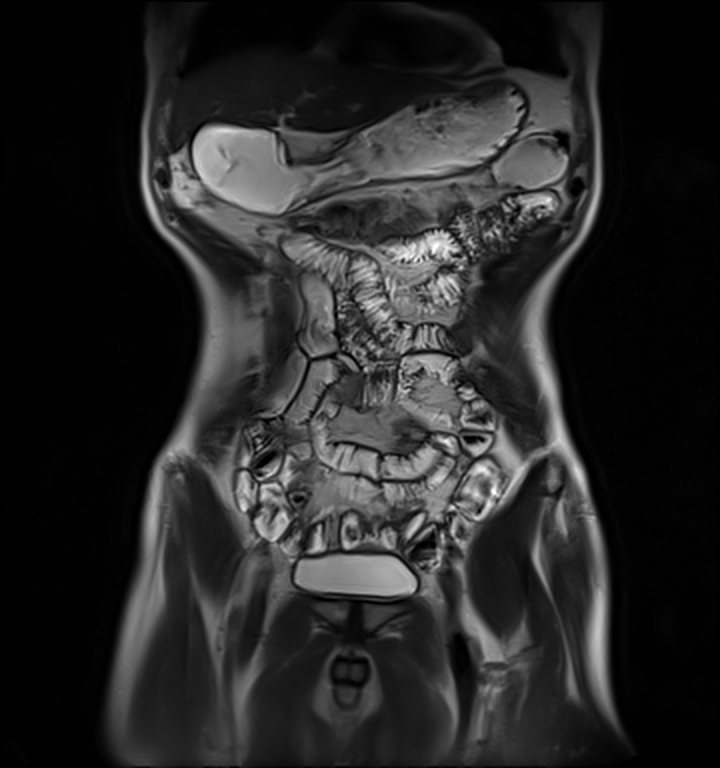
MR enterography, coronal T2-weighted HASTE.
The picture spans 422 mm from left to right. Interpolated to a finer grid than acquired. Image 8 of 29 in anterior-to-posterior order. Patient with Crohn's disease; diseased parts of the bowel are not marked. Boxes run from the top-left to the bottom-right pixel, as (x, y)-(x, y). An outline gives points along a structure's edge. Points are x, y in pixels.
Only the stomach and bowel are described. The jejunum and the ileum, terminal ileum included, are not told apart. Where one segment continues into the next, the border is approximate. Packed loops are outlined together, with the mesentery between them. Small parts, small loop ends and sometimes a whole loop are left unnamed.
This slice shows the stomach on both sides of the midline, the jejunum/ileum on both sides of the midline, the transverse colon on both sides of the midline and the sigmoid colon on the patient's left.
The stomach lies at outline (490, 78) (507, 78) (521, 86) (529, 98) (529, 115) (525, 127) (507, 149) (483, 169) (465, 175) (342, 189) (283, 217) (262, 217) (212, 201) (190, 167) (190, 136) (200, 124) (210, 120) (273, 128) (287, 142) (294, 160) (307, 160) (333, 150) (350, 132) (406, 102) (436, 92) (459, 92).
Jejunum/ileum: outline (538, 190) (555, 190) (559, 194) (555, 213) (503, 253) (484, 259) (473, 270) (465, 290) (467, 303) (479, 316) (471, 355) (489, 366) (487, 395) (499, 420) (489, 453) (474, 459) (453, 489) (451, 485) (442, 485) (425, 492) (427, 511) (410, 515) (397, 528) (401, 538) (399, 553) (360, 551) (288, 559) (275, 545) (256, 537) (248, 516) (234, 503) (232, 474) (242, 426) (256, 413) (264, 397) (264, 374) (268, 369) (266, 344) (272, 339) (272, 326) (262, 313) (258, 272) (270, 266) (262, 259) (262, 252) (271, 248) (287, 262) (278, 242) (288, 236) (305, 236) (369, 252) (378, 240) (417, 236) (442, 228) (453, 230) (487, 212) (502, 198), excluding the area inside outline (404, 290) (421, 292) (421, 319) (415, 323) (402, 319) (394, 309) (394, 298), outline (428, 374) (453, 390) (457, 400) (457, 409) (453, 413) (445, 407) (428, 409) (412, 395) (416, 382), outline (394, 402) (403, 402) (403, 409) (410, 416) (439, 422) (447, 431) (428, 427) (429, 439) (417, 453) (380, 451) (363, 443) (330, 437) (328, 424) (344, 406) (356, 412) (371, 412) and outline (312, 466) (322, 476) (339, 476) (343, 497) (357, 507) (324, 507) (319, 513) (308, 513) (312, 486) (306, 472).
The transverse colon lies at outline (550, 130) (565, 130) (569, 134) (571, 161) (567, 175) (549, 189) (500, 195) (467, 221) (440, 225) (417, 235) (378, 239) (369, 247) (328, 243) (323, 237) (298, 233) (290, 227) (292, 218) (313, 218) (334, 202) (374, 198) (399, 202) (410, 192) (448, 182) (487, 184) (486, 170) (504, 150) (532, 132).
The sigmoid colon appears in 2 parts: box (392, 416)-(429, 453); outline (482, 456) (495, 456) (505, 472) (505, 487) (491, 513) (475, 522) (471, 537) (455, 548) (455, 559) (447, 567) (435, 571) (418, 569) (400, 555) (400, 524) (418, 512) (427, 512) (432, 522) (439, 522) (458, 478).